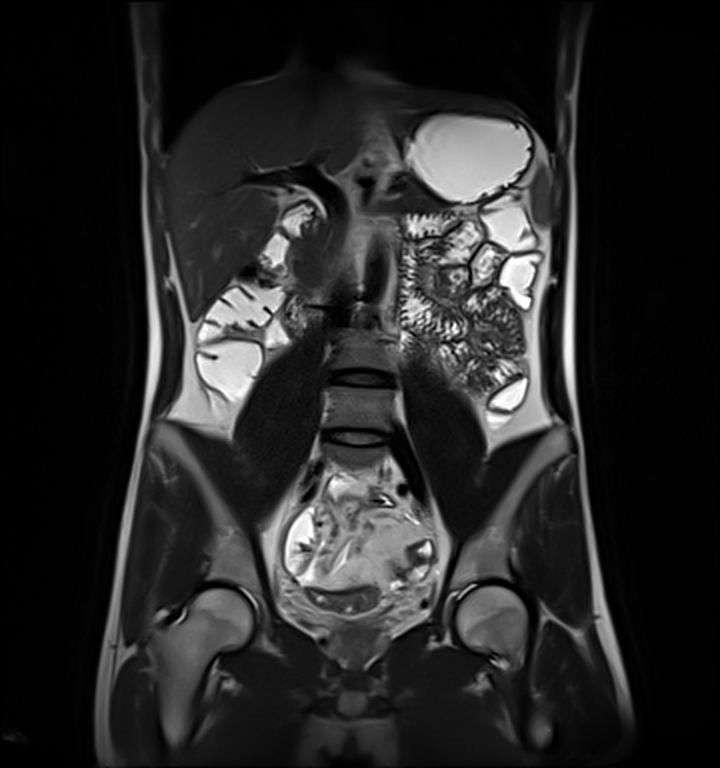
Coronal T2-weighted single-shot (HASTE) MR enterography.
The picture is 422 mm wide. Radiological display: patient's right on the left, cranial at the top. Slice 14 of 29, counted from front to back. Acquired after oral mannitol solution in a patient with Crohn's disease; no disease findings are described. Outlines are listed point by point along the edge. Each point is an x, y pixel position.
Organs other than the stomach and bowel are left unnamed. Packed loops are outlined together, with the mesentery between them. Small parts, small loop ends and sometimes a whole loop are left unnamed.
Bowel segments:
- Stomach: outline 438,110 499,114 523,122 533,136 529,169 511,189 481,205 450,205 438,199 410,173 398,151 398,142 426,114
- Duodenum: outline 302,198 309,198 317,206 317,215 305,233 290,243 278,220 284,208; outline 290,290 323,298 321,317 312,321 297,339 288,335 282,321 282,304
- Small bowel: outline 276,316 279,316 283,324 289,343 268,349 262,341 262,332 268,322; outline 306,506 317,510 319,541 323,544 315,587 322,592 349,592 360,586 377,588 377,601 355,617 340,615 333,607 314,605 310,594 296,585 282,567 280,546 284,532 290,520; outline 374,492 383,492 397,504 397,509 384,511 370,505 368,498; outline 420,540 431,540 435,544 437,565 417,587 392,593 392,574 408,563 406,550; outline 436,210 453,210 477,220 485,239 503,252 495,281 523,320 525,361 519,364 513,379 489,395 476,397 444,381 408,359 398,347 396,292 404,242 398,239 394,226 404,212 425,214
- Ascending colon: outline 274,234 287,242 285,299 279,311 259,330 265,352 263,367 245,399 221,411 212,411 194,367 196,328 208,306 230,285 232,276 253,262 262,244
- Transverse colon: outline 508,192 515,192 523,202 523,215 499,229 484,227 478,219 480,206
- Descending colon: outline 524,212 527,212 537,234 537,249 543,254 531,288 533,303 525,313 498,285 498,272 508,252 494,245 484,231 484,228 499,230 519,220; outline 522,362 529,370 525,401 507,423 494,427 486,421 486,400 516,377
- Sigmoid colon: outline 336,470 359,478 363,484 361,493 339,503 328,501 324,495 326,480